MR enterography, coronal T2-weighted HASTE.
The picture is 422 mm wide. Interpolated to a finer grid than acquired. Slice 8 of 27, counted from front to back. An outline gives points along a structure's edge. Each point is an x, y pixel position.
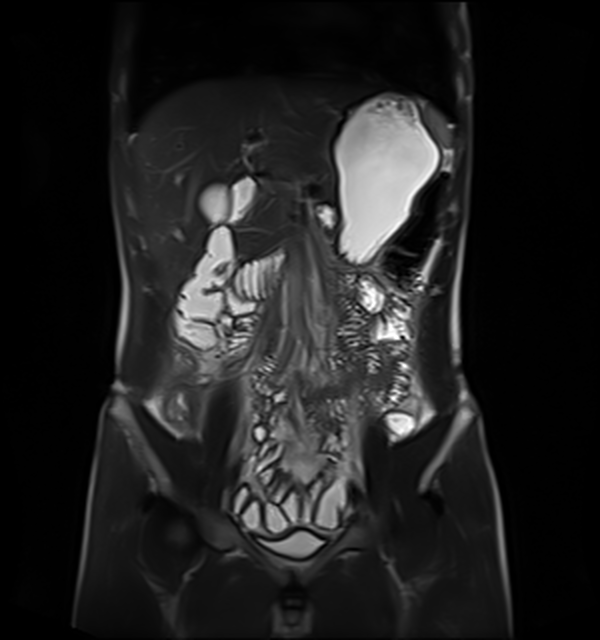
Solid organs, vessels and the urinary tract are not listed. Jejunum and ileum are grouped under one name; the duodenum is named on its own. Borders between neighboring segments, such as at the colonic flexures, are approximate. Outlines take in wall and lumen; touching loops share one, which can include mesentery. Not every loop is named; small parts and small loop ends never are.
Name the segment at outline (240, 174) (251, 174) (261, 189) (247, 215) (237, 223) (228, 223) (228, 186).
Duodenum.
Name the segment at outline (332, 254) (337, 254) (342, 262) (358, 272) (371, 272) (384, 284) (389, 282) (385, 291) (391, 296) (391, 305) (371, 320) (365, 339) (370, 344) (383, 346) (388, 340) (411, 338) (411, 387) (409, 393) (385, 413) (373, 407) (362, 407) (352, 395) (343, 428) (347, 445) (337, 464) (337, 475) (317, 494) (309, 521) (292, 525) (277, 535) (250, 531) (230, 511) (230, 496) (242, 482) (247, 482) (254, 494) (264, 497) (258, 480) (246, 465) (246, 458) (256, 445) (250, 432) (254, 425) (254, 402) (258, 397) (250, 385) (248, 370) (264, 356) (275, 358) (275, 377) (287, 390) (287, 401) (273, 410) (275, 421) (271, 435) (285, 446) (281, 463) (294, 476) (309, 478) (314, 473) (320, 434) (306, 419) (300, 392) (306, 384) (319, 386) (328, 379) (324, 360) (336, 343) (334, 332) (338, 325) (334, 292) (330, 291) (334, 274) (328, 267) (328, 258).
Small bowel.
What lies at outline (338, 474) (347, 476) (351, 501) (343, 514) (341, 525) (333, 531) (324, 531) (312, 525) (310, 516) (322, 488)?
Sigmoid colon.
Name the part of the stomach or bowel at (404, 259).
Transverse colon.
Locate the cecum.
Outline (174, 382) (189, 382) (199, 396) (199, 415) (194, 419) (192, 412) (186, 407) (186, 394) (183, 391) (173, 394) (173, 417) (179, 427) (174, 427) (164, 417) (164, 394).
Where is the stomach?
Outline (378, 92) (401, 92) (415, 98) (425, 125) (443, 152) (443, 159) (441, 167) (421, 192) (411, 219) (371, 263) (354, 267) (334, 251) (338, 214) (336, 170) (330, 157) (330, 142) (344, 112) (352, 104).
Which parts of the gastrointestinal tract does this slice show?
Seen on this image: the stomach on the left side, the duodenum, the small bowel on both sides, the cecum on the right side, the ascending colon on the right side, the transverse colon on both sides and the sigmoid colon.